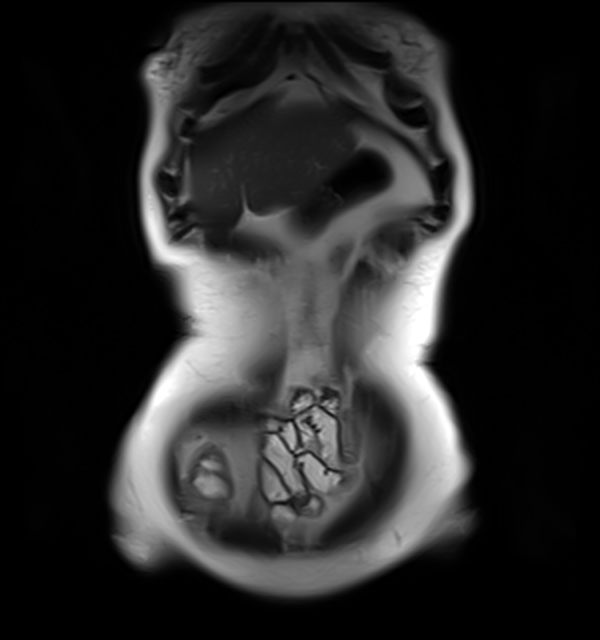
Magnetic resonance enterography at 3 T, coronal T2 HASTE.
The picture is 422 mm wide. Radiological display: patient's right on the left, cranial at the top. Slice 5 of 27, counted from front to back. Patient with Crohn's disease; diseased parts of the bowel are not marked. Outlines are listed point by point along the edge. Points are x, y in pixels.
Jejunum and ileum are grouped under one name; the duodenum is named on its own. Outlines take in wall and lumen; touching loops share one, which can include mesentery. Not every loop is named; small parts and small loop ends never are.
Bowel segments:
- Stomach: outline 364,146 375,146 387,158 393,172 389,187 340,211 317,237 304,239 290,235 280,225 280,216 292,206 317,198 324,191 330,174
- Small intestine: outline 202,444 215,446 225,458 233,493 223,503 204,499 188,479 192,456; outline 322,386 329,386 339,394 341,405 337,417 344,432 351,428 357,434 359,457 353,465 333,464 334,468 347,474 349,481 331,493 321,494 323,511 319,515 298,517 293,523 278,525 270,519 258,489 256,466 260,461 260,420 264,416 289,418 288,402 294,390 307,388 319,394